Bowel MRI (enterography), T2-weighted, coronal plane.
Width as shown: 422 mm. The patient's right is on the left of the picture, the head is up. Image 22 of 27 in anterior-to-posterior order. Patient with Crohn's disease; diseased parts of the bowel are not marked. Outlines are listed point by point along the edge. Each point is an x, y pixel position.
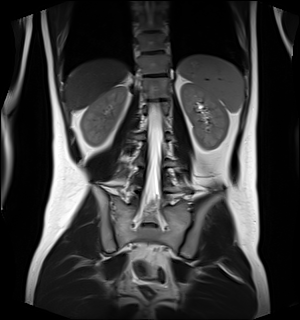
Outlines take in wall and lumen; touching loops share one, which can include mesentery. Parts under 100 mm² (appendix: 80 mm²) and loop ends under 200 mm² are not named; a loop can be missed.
The slice passes through the sigmoid colon and the rectum.
The sigmoid colon lies at outline 138,258 143,258 148,261 150,265 151,277 139,278 133,272 131,261.
Rectum, 2 separate parts: outline 135,285 146,285 148,287 151,287 157,295 151,301 148,301 141,296 139,290; outline 160,267 161,267 164,270 165,274 166,275 166,278 165,279 165,282 164,283 159,283 158,282 153,282 150,280 140,279 147,279 148,278 156,278 157,273 158,272 157,270.